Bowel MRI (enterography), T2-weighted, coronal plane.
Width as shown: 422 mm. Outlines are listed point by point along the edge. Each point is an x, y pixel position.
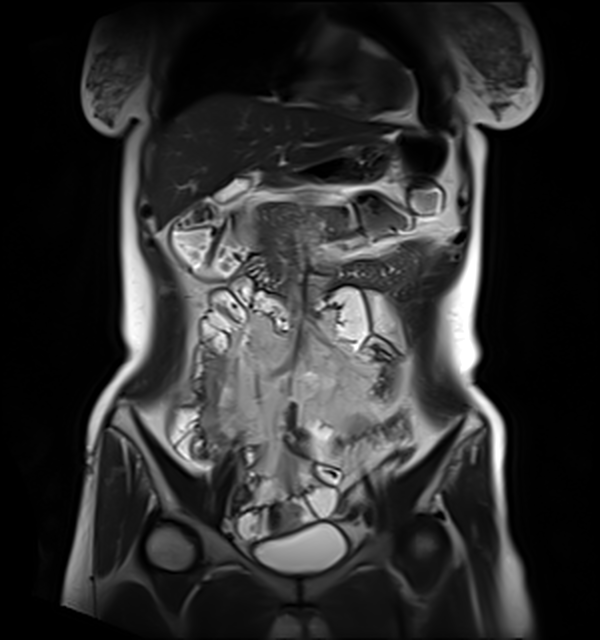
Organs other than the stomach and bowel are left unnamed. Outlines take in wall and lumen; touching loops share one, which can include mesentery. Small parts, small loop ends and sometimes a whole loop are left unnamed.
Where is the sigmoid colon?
Outline 364,476 369,476 369,491 361,502 357,515 349,521 342,521 342,516 336,513 340,496; outline 412,432 415,444 413,455 391,473 374,471 374,468 388,454 391,454 394,448 403,446 410,441.
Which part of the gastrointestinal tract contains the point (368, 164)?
Stomach.
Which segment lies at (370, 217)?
Transverse colon.
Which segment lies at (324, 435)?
Small intestine.
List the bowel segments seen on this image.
This slice shows the stomach, the small intestine on both sides, the transverse colon on both sides and the sigmoid colon on the left side.